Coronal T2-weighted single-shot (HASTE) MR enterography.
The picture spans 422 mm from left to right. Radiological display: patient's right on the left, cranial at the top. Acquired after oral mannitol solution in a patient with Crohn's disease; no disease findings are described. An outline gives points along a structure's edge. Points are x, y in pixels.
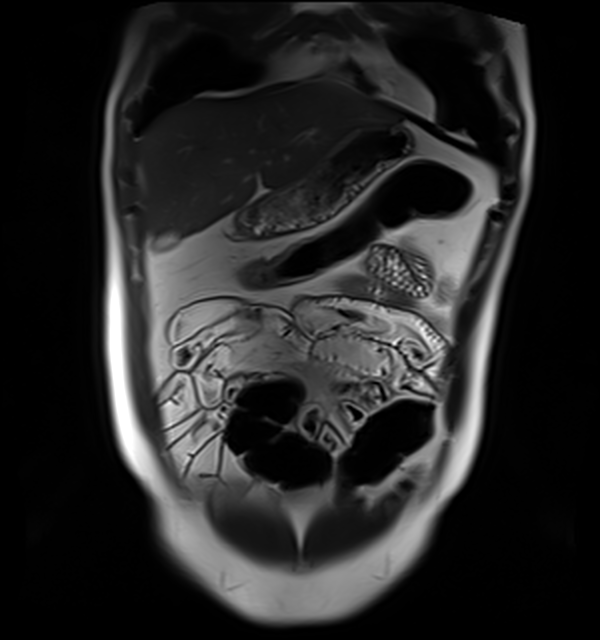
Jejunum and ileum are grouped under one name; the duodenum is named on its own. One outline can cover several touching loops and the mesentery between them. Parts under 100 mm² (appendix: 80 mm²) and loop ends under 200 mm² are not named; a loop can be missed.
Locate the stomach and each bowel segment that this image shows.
Seen on this image: the stomach on both sides of the midline, the small intestine (jejunum and ileum) on both sides of the midline, the transverse colon on both sides of the midline and the sigmoid colon on both sides of the midline.
The stomach occupies outline 364,126 407,128 415,142 413,153 376,177 337,215 311,229 271,239 252,239 234,231 234,218 240,210 268,192 307,178 322,156.
The small intestine (jejunum and ileum) lies at outline 374,244 389,244 400,250 419,252 433,268 435,289 417,302 415,311 431,322 449,342 445,377 439,384 437,395 433,396 435,405 404,397 380,407 355,430 337,461 332,461 330,450 321,439 303,431 292,431 292,418 304,404 313,404 326,416 334,417 340,399 334,389 336,366 314,359 289,341 262,329 233,344 233,361 238,370 265,375 239,388 235,407 223,424 223,439 229,453 257,483 250,483 241,493 234,493 219,479 182,477 164,445 158,419 158,394 166,378 174,371 168,359 168,318 190,302 218,296 289,310 290,300 296,296 341,294 332,285 334,278 367,278 364,260.
The transverse colon is seen at outline 416,158 449,164 473,182 473,195 457,215 449,219 416,219 399,231 378,239 355,259 297,285 267,291 250,291 240,285 238,274 250,262 283,254 296,242 333,228 363,204 398,166.
The sigmoid colon lies in 2 separate regions: outline 272,370 283,370 301,378 307,390 305,403 285,427 319,440 331,456 329,475 299,491 284,489 279,479 270,481 256,477 230,453 224,439 224,424 236,407 240,388; outline 404,398 427,402 435,408 437,419 431,439 402,459 383,481 360,485 347,497 338,499 334,493 334,480 344,446 352,441 356,430 374,412.